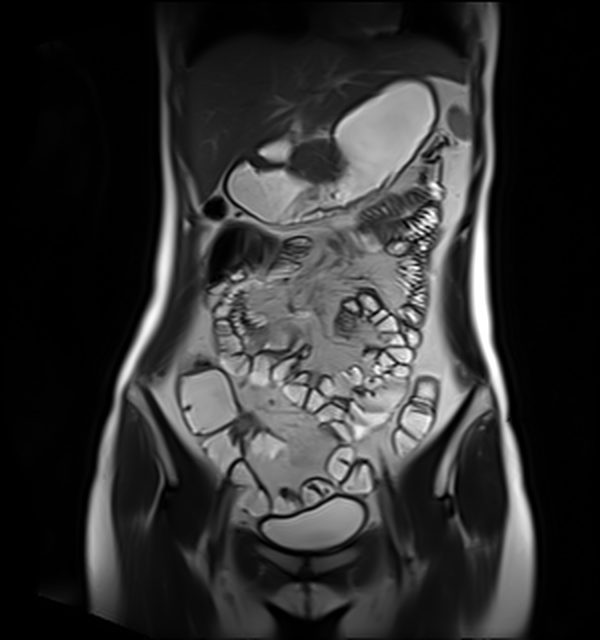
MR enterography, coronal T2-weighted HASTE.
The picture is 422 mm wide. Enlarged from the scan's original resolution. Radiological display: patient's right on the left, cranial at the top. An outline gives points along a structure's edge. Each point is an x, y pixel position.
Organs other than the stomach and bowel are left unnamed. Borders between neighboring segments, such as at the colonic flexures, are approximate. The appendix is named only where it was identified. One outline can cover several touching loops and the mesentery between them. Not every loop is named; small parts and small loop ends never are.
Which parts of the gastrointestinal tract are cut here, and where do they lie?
The stomach is seen at outline (400, 76) (427, 80) (435, 88) (439, 119) (413, 161) (393, 183) (335, 215) (324, 215) (285, 227) (262, 223) (228, 199) (222, 184) (230, 166) (242, 156) (255, 156) (268, 164) (285, 164) (294, 174) (314, 184) (335, 180) (344, 169) (344, 160) (330, 135) (334, 122) (344, 110) (373, 94) (388, 80).
The duodenum is seen at outline (280, 136) (289, 136) (293, 140) (293, 155) (287, 163) (268, 163) (256, 157) (254, 150) (258, 144).
Small intestine, 2 separate parts: outline (414, 190) (429, 192) (433, 201) (441, 204) (443, 217) (439, 224) (441, 237) (425, 270) (429, 305) (421, 326) (423, 339) (411, 362) (409, 385) (403, 401) (393, 410) (389, 421) (351, 444) (357, 459) (343, 480) (343, 489) (349, 493) (336, 491) (317, 505) (289, 515) (248, 515) (236, 505) (236, 490) (226, 479) (230, 464) (239, 464) (245, 458) (265, 489) (275, 496) (284, 486) (297, 490) (304, 480) (325, 476) (324, 462) (338, 442) (329, 431) (320, 427) (315, 415) (292, 405) (279, 387) (250, 385) (218, 365) (212, 314) (204, 303) (206, 286) (221, 284) (236, 270) (247, 270) (263, 278) (286, 238) (307, 236) (311, 247) (295, 273) (287, 279) (249, 288) (245, 305) (254, 312) (261, 312) (267, 318) (267, 325) (253, 334) (247, 344) (247, 353) (257, 352) (264, 342) (272, 350) (283, 350) (294, 338) (301, 338) (311, 346) (311, 353) (299, 362) (300, 370) (328, 376) (337, 376) (338, 372) (354, 364) (367, 370) (362, 352) (366, 346) (382, 345) (378, 332) (371, 323) (358, 319) (353, 331) (347, 337) (340, 337) (334, 331) (334, 318) (340, 302) (360, 288) (373, 288) (383, 305) (395, 312) (406, 301) (406, 294) (396, 273) (398, 258) (378, 251) (378, 240) (365, 229) (356, 227) (358, 216) (364, 208) (390, 194) (401, 196), minus the area inside outline (340, 380) (349, 386) (349, 393) (347, 395) (342, 395) (338, 391) (338, 382); outline (240, 406) (251, 412) (262, 426) (269, 428) (285, 442) (285, 447) (277, 457) (266, 459) (251, 453) (246, 455) (238, 442) (234, 441) (230, 426) (240, 417).
The cecum is seen at outline (224, 426) (227, 426) (225, 429) (231, 432) (233, 441) (243, 450) (245, 457) (239, 463) (230, 463) (229, 467) (220, 469) (204, 453) (202, 442) (212, 430) (219, 430).
The ascending colon occupies outline (198, 356) (207, 358) (229, 374) (239, 402) (239, 417) (229, 425) (212, 429) (205, 437) (188, 433) (174, 393) (176, 376).
The transverse colon lies in 3 separate regions: outline (214, 194) (225, 200) (229, 208) (228, 218) (253, 222) (279, 240) (279, 249) (263, 273) (236, 269) (221, 283) (204, 283) (204, 254) (222, 223) (210, 221) (202, 215) (202, 202); outline (342, 226) (365, 230) (377, 240) (377, 251) (350, 251) (330, 245) (330, 234) (337, 232); outline (438, 136) (445, 136) (449, 140) (449, 147) (441, 152) (445, 158) (445, 171) (441, 183) (426, 191) (420, 185) (420, 172) (424, 167) (420, 158) (422, 152).
The sigmoid colon lies in 2 separate regions: outline (358, 458) (367, 458) (375, 466) (375, 487) (365, 495) (350, 493) (344, 489) (344, 480); outline (420, 376) (433, 376) (439, 382) (435, 423) (411, 453) (398, 457) (392, 451) (390, 434) (396, 427) (400, 408) (408, 401) (414, 382).